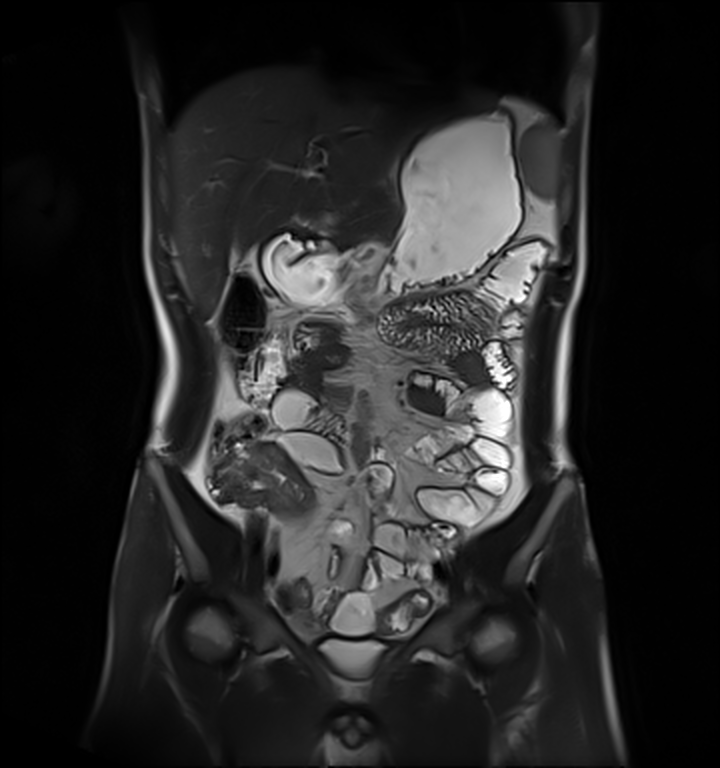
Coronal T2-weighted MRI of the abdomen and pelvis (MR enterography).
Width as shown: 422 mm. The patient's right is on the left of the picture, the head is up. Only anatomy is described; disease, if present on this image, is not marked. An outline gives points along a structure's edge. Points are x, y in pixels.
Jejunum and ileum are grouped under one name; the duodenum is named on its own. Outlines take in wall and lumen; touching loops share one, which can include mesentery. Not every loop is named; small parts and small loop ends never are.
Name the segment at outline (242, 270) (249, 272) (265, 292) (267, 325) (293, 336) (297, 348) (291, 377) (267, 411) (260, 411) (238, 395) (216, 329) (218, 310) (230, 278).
Transverse colon.
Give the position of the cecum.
Outline (232, 440) (245, 440) (245, 447) (233, 465) (217, 476) (217, 499) (214, 501) (202, 483) (206, 452) (210, 444).
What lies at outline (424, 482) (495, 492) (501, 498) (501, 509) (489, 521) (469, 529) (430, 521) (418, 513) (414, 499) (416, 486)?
Sigmoid colon.
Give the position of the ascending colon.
Outline (248, 412) (261, 412) (267, 418) (267, 427) (259, 435) (212, 443) (214, 424) (218, 420) (229, 422).
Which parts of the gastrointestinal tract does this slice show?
The slice passes through the stomach on both sides, the small bowel on both sides, the cecum on the right side, the ascending colon on the right side, the transverse colon on both sides and the sigmoid colon on the left side.